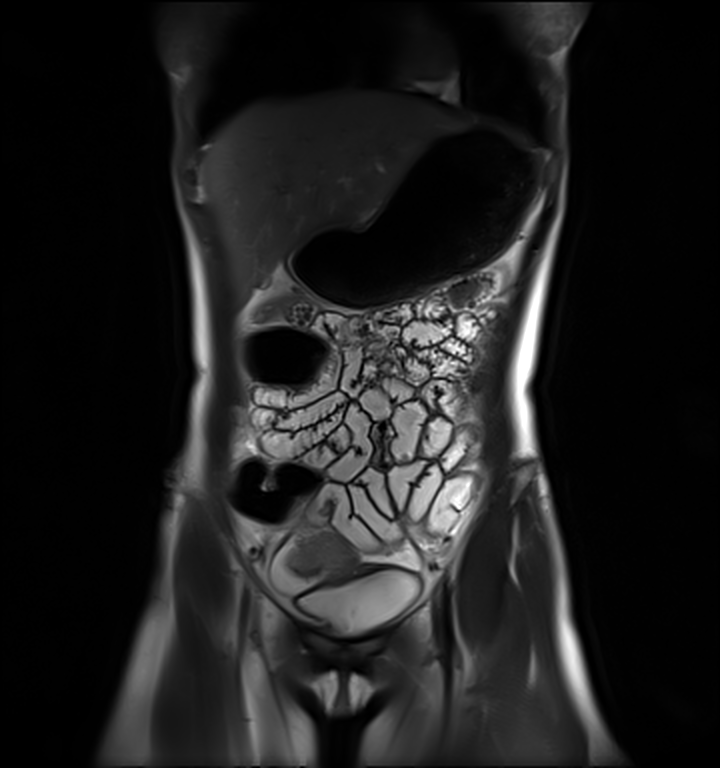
Coronal T2-weighted single-shot (HASTE) MR enterography.
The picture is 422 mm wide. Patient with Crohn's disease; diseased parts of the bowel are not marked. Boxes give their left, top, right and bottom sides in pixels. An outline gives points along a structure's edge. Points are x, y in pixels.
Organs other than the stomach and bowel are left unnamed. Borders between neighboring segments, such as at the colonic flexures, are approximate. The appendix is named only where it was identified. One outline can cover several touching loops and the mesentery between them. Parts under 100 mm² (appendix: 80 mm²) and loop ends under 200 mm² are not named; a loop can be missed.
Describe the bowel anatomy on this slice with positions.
Stomach: outline (474, 122) (507, 128) (535, 146) (545, 162) (543, 193) (513, 243) (497, 259) (456, 273) (423, 293) (363, 309) (328, 303) (288, 275) (284, 260) (308, 232) (330, 222) (367, 222) (436, 134).
The small bowel occupies outline (432, 292) (443, 298) (452, 312) (497, 308) (495, 321) (477, 344) (479, 357) (469, 372) (467, 405) (459, 420) (475, 430) (465, 467) (477, 474) (479, 483) (469, 505) (461, 512) (453, 535) (430, 537) (419, 525) (410, 525) (409, 541) (401, 547) (360, 555) (333, 529) (314, 529) (302, 521) (302, 508) (324, 485) (324, 476) (305, 463) (282, 463) (258, 449) (258, 432) (250, 423) (252, 390) (260, 385) (256, 380) (284, 390) (299, 390) (316, 383) (332, 351) (330, 340) (318, 323) (322, 312) (365, 314).
The transverse colon lies in 2 separate regions: box left=254, top=292, right=321, bottom=325; outline (484, 266) (501, 268) (505, 276) (501, 295) (489, 303) (479, 307) (454, 307) (434, 293) (434, 288) (452, 276).
The sigmoid colon lies in 2 separate regions: outline (250, 454) (257, 454) (269, 466) (269, 473) (261, 480) (262, 488) (280, 464) (305, 464) (323, 476) (323, 485) (283, 523) (252, 521) (226, 497) (226, 486); box left=242, top=328, right=329, bottom=389.